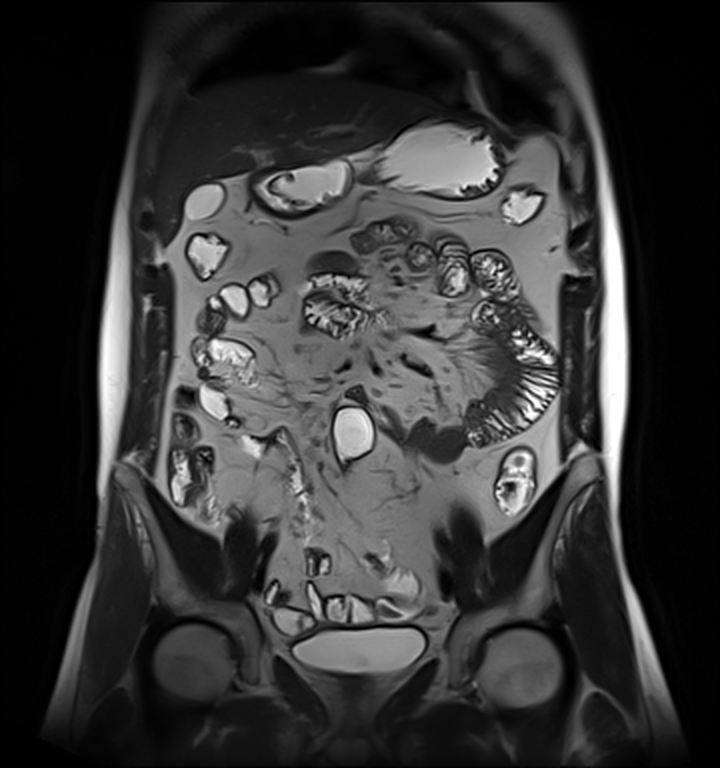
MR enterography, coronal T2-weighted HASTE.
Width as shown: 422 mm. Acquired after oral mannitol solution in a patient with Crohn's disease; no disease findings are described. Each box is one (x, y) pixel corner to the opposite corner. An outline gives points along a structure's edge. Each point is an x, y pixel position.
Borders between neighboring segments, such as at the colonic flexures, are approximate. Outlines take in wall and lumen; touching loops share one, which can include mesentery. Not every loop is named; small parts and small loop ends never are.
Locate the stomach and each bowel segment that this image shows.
The slice passes through the stomach on both sides of the midline, the small intestine on both sides of the midline, the cecum on the patient's right, the ascending colon on the patient's right, the transverse colon on both sides of the midline, the descending colon on the patient's left and the sigmoid colon.
The stomach lies in 2 separate regions: box (248, 156) to (355, 219); box (370, 118) to (505, 201).
The small intestine appears in 7 parts: outline 266,272 277,276 281,284 279,295 267,309 254,307 243,321 228,319 221,334 253,348 257,372 257,385 250,387 240,383 229,365 222,363 217,366 217,371 227,380 225,393 231,400 231,409 243,420 239,429 230,429 204,413 198,405 198,378 190,357 190,342 196,335 194,322 206,298 224,284 245,284; box (192, 444) to (221, 525); outline 278,426 285,426 291,434 305,481 311,490 311,507 319,518 307,537 302,535 294,500 286,489 284,456 279,451 270,451 261,459 252,459 242,451 238,441 240,434 267,436; outline 308,546 327,552 333,562 327,575 313,578 315,587 324,596 351,592 362,598 379,598 387,594 405,612 407,621 391,625 382,625 379,621 365,625 320,623 297,637 282,635 268,617 264,590 277,578 289,592 289,603 305,610 308,600 304,584 308,574 304,550; box (300, 250) to (383, 339); box (344, 384) to (367, 405); outline 390,216 411,218 417,224 415,239 420,242 445,230 465,240 470,250 497,248 505,252 523,297 537,314 539,335 559,354 561,389 539,421 507,441 466,447 447,465 434,463 423,455 404,453 380,429 380,416 382,408 389,408 406,428 420,418 429,418 438,428 457,426 462,423 468,402 481,398 494,385 488,368 478,359 476,346 480,336 470,321 470,310 480,294 477,289 470,289 459,297 442,297 436,289 435,269 421,273 408,269 405,243 382,245 367,255 352,249 352,232 372,220.
The cecum lies at box (166, 444) to (201, 507).
Ascending colon: box (172, 386) to (199, 447).
The transverse colon appears in 2 parts: box (184, 232) to (231, 281); box (500, 184) to (545, 225).
The descending colon lies at box (492, 444) to (537, 515).
Sigmoid colon, 2 separate parts: box (330, 404) to (375, 469); outline 380,552 391,552 398,566 413,570 421,580 421,593 417,598 423,608 421,615 408,619 396,600 384,593 384,576 374,559.